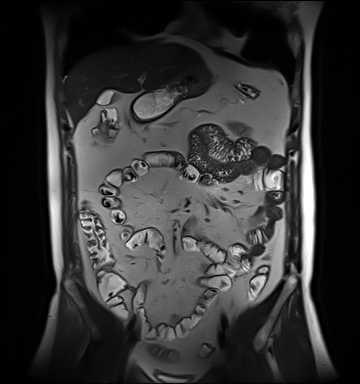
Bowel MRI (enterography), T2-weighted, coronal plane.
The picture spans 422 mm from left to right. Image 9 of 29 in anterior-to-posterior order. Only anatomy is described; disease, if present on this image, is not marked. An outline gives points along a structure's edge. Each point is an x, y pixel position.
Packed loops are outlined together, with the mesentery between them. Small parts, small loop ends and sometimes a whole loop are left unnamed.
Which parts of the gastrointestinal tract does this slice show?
The slice passes through the stomach on both sides, the small intestine on both sides, the cecum on the right side, the ascending colon on the right side, the transverse colon on both sides, the descending colon on the left side and the sigmoid colon on both sides.
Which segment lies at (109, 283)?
Cecum.
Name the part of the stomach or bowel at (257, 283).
Descending colon.
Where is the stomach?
Outline 206,69 211,72 214,80 204,93 180,101 167,113 154,121 140,124 133,120 129,110 130,103 140,93 153,90 173,80 177,80 188,72 200,73.
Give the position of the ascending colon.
Outline 84,200 90,203 92,209 99,215 105,228 105,238 115,260 112,266 103,266 89,257 86,236 78,218 78,211; outline 106,129 113,140 107,144 94,145 96,136 101,130.
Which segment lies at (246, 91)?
Transverse colon.